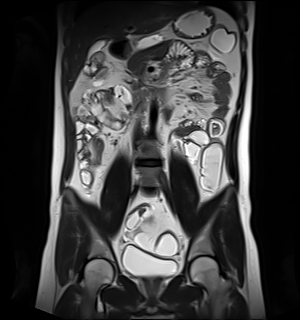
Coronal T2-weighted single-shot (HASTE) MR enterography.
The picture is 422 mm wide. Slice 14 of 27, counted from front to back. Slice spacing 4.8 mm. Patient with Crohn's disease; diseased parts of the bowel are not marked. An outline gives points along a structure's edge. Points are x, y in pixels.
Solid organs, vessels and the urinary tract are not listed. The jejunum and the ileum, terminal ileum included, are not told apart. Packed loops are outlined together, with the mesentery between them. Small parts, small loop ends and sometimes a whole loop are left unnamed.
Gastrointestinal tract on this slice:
- Stomach: outline (154, 33) (159, 33) (165, 39) (143, 49) (134, 48) (134, 39) (141, 38); outline (198, 8) (209, 9) (214, 14) (215, 24) (211, 31) (205, 36) (199, 38) (173, 36) (172, 23) (174, 20) (180, 14)
- Duodenum: outline (119, 38) (128, 39) (131, 47) (131, 54) (125, 59) (120, 59) (113, 56) (108, 49) (109, 45); outline (143, 86) (146, 88) (155, 89) (162, 88) (164, 90) (162, 95) (163, 104) (159, 105) (153, 97) (147, 101) (143, 97) (139, 97) (134, 101) (134, 94) (137, 91) (140, 91)
- Small intestine: outline (117, 84) (124, 85) (130, 91) (132, 95) (132, 103) (130, 107) (126, 106) (118, 98) (115, 98) (113, 102) (109, 104) (107, 97) (102, 102) (102, 107) (107, 109) (112, 116) (117, 119) (121, 118) (119, 115) (120, 112) (129, 117) (129, 119) (124, 123) (120, 129) (113, 130) (105, 125) (102, 125) (98, 121) (93, 123) (79, 119) (76, 114) (76, 110) (82, 103) (81, 98) (85, 91) (90, 89) (94, 92) (101, 89) (107, 89); outline (94, 137) (100, 138) (103, 141) (104, 146) (101, 155) (101, 163) (96, 166) (92, 164) (88, 168) (93, 175) (93, 180) (89, 188) (91, 191) (88, 197) (85, 194) (85, 190) (81, 186) (82, 182) (80, 179) (80, 169) (78, 164) (79, 161) (84, 158) (85, 150) (90, 152) (92, 158) (95, 156) (95, 150) (93, 144); outline (141, 203) (151, 204) (153, 209) (149, 215) (142, 219) (141, 222) (133, 231) (129, 232) (130, 234) (128, 236) (131, 238) (124, 241) (122, 233) (125, 231) (124, 226) (126, 218) (130, 212); outline (165, 105) (168, 108) (168, 111) (170, 110) (172, 107) (173, 108) (173, 110) (171, 112) (171, 115) (167, 120) (167, 125) (165, 122) (165, 119) (162, 111) (162, 108); outline (176, 39) (183, 41) (195, 51) (206, 51) (213, 62) (217, 61) (224, 64) (226, 71) (230, 75) (228, 82) (231, 93) (228, 101) (228, 110) (224, 117) (224, 130) (219, 136) (212, 137) (210, 141) (201, 149) (195, 163) (191, 163) (181, 153) (173, 152) (168, 139) (180, 122) (186, 119) (192, 120) (194, 122) (203, 118) (207, 120) (212, 116) (213, 111) (217, 107) (214, 99) (215, 86) (212, 82) (213, 80) (206, 76) (204, 68) (190, 67) (183, 70) (178, 70) (173, 66) (170, 56) (166, 54) (171, 41); outline (195, 92) (201, 94) (204, 99) (208, 99) (209, 100) (206, 102) (193, 101) (187, 94) (191, 94)
- Cecum: outline (78, 138) (80, 138) (82, 140) (88, 142) (86, 143) (86, 145) (82, 148) (83, 158) (80, 160) (79, 160) (77, 157) (77, 140)
- Ascending colon: outline (74, 105) (78, 106) (75, 110) (75, 114) (80, 121) (93, 124) (98, 122) (101, 125) (100, 131) (89, 141) (86, 141) (80, 137) (78, 137) (77, 139) (76, 137) (76, 128) (72, 120) (75, 115) (73, 113)
- Transverse colon: outline (95, 51) (104, 52) (105, 61) (103, 65) (107, 67) (107, 73) (103, 79) (102, 84) (99, 86) (95, 86) (93, 84) (93, 79) (87, 78) (82, 72) (82, 68) (89, 61) (90, 57); outline (218, 25) (222, 25) (228, 31) (234, 32) (236, 34) (236, 42) (229, 52) (223, 54) (220, 60) (214, 61) (208, 54) (207, 49) (210, 44) (209, 36) (212, 30)
- Descending colon: outline (214, 140) (220, 141) (223, 146) (221, 172) (219, 175) (202, 175) (200, 173) (202, 151) (211, 141)
- Sigmoid colon: outline (138, 227) (154, 237) (156, 237) (164, 231) (171, 231) (178, 241) (177, 254) (173, 256) (160, 257) (141, 249) (133, 240) (134, 231); outline (221, 173) (219, 185) (213, 192) (210, 193) (201, 187) (199, 183) (199, 178) (201, 175) (219, 176)